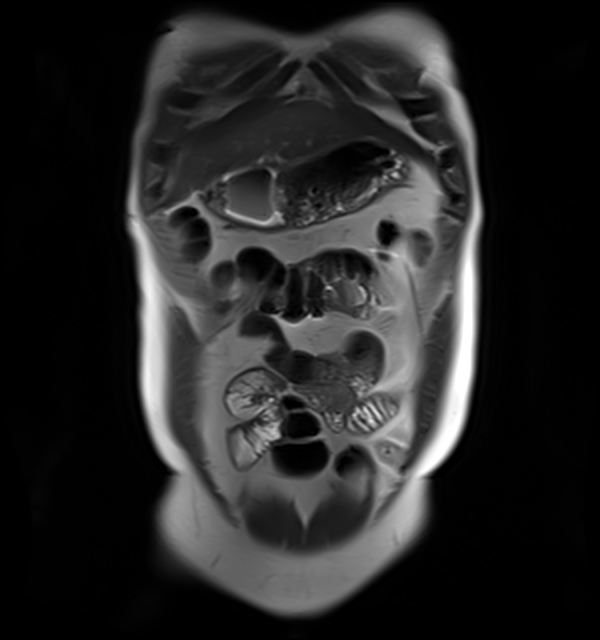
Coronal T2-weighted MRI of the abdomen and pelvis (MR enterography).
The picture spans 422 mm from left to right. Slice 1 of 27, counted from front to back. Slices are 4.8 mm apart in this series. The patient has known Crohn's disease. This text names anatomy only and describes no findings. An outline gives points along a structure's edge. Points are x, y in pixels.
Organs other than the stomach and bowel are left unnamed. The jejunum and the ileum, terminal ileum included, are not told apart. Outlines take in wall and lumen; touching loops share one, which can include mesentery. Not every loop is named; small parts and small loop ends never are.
Seen on this image: the stomach on both sides, the small intestine on both sides, the transverse colon on both sides, the descending colon on the left side and the sigmoid colon.
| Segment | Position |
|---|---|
| stomach | outline (360, 138) (375, 138) (401, 152) (407, 158) (409, 175) (399, 187) (382, 193) (353, 213) (301, 229) (284, 227) (279, 231) (262, 231) (214, 215) (200, 199) (200, 190) (224, 170) (256, 162) (289, 166) (336, 144) |
| small intestine | outline (302, 270) (315, 272) (326, 280) (363, 282) (377, 276) (375, 287) (385, 294) (387, 303) (376, 307) (369, 319) (356, 319) (335, 309) (326, 311) (321, 317) (304, 317) (297, 323) (290, 323) (275, 313) (269, 317) (273, 318) (292, 350) (303, 350) (314, 356) (341, 352) (348, 334) (356, 330) (375, 334) (383, 344) (383, 373) (371, 389) (395, 396) (399, 411) (377, 431) (369, 435) (354, 435) (349, 431) (334, 433) (311, 409) (292, 409) (283, 420) (283, 439) (251, 467) (236, 469) (228, 453) (226, 434) (240, 420) (224, 407) (224, 390) (242, 370) (267, 366) (264, 356) (276, 345) (271, 335) (242, 337) (242, 322) (248, 314) (260, 309) (260, 300) (268, 288) (281, 286) (294, 272) |
| transverse colon | outline (184, 204) (195, 206) (211, 228) (211, 249) (203, 259) (195, 263) (182, 255) (180, 236) (168, 223) (168, 214); outline (246, 246) (263, 246) (286, 266) (297, 264) (326, 248) (355, 248) (373, 260) (377, 275) (363, 281) (326, 279) (315, 271) (302, 269) (294, 271) (275, 287) (246, 281) (237, 275) (227, 285) (216, 285) (210, 275) (212, 266) (220, 260) (233, 260); outline (386, 216) (391, 216) (404, 230) (421, 228) (429, 234) (431, 251) (421, 263) (414, 261) (405, 239) (393, 248) (387, 261) (376, 255) (376, 224) |
| descending colon | outline (380, 440) (389, 440) (401, 446) (403, 457) (399, 463) (388, 465) (382, 461) (376, 451) (376, 444) |
| sigmoid colon | outline (298, 408) (317, 418) (319, 433) (315, 437) (323, 440) (329, 450) (327, 465) (319, 473) (307, 477) (284, 475) (272, 461) (272, 448) (284, 439) (284, 420); outline (350, 444) (363, 446) (369, 452) (373, 465) (371, 469) (354, 471) (340, 477) (334, 469) (334, 460) |